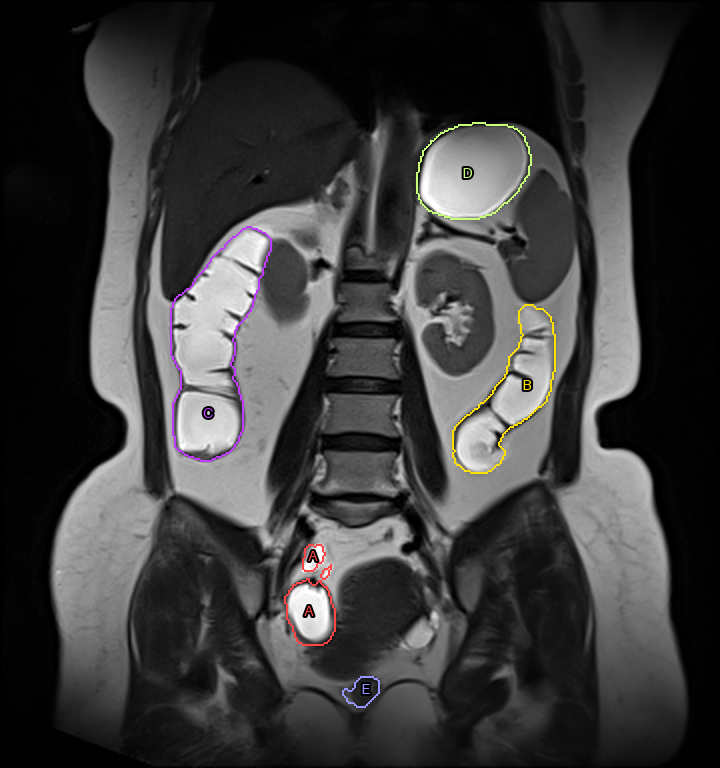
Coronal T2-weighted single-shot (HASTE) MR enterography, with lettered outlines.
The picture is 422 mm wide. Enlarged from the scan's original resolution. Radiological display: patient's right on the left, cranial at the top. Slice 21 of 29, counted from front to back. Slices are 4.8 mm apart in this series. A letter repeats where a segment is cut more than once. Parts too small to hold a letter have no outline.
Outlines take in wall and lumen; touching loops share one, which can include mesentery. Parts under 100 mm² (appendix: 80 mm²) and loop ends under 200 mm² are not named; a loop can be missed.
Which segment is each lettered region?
A: sigmoid colon
B: descending colon
C: ascending colon
D: stomach
E: rectum